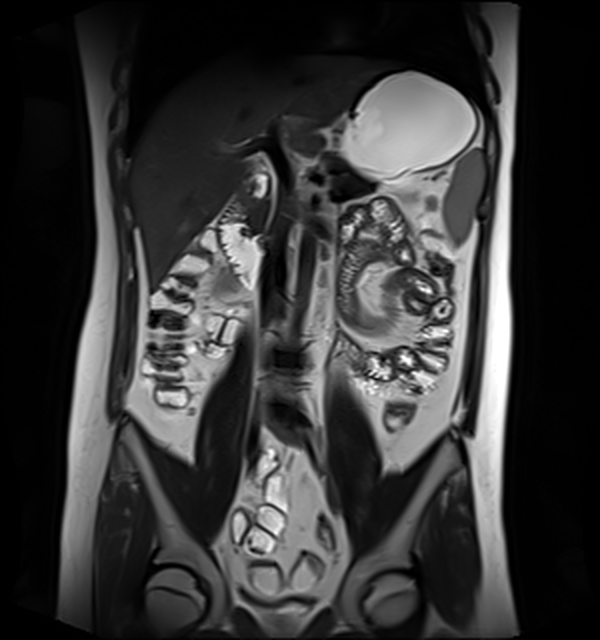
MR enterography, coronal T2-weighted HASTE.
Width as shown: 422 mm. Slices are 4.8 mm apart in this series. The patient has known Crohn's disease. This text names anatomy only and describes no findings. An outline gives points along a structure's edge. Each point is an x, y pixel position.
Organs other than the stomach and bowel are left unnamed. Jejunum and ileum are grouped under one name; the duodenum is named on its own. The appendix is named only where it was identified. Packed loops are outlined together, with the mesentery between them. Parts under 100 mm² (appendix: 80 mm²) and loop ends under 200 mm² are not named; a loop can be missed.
This slice shows the stomach to the left of the midline, the duodenum on both sides of the midline, the jejunum/ileum on both sides of the midline, the ascending colon to the right of the midline, the descending colon to the left of the midline and the sigmoid colon.
Bowel segments:
- Stomach: outline (406, 68) (429, 72) (459, 88) (473, 104) (479, 127) (471, 145) (451, 163) (427, 173) (410, 175) (401, 185) (384, 185) (364, 179) (342, 159) (336, 147) (336, 134) (364, 88) (388, 72)
- Duodenum: outline (254, 168) (263, 168) (269, 172) (271, 191) (263, 201) (259, 197) (250, 197) (243, 208) (247, 214) (245, 223) (254, 232) (261, 232) (265, 236) (259, 277) (255, 287) (248, 291) (238, 283) (218, 249) (216, 222) (232, 201) (242, 180); outline (354, 202) (359, 202) (367, 210) (367, 221) (345, 243) (338, 243) (336, 220)
- Jejunum/ileum: outline (234, 304) (243, 304) (247, 308) (247, 315) (243, 318) (229, 351) (221, 359) (210, 359) (201, 353) (194, 353) (188, 340) (206, 335) (202, 316) (210, 312) (225, 312) (226, 308); outline (266, 448) (275, 448) (281, 460) (289, 498) (287, 523) (271, 553) (246, 555) (230, 539) (230, 516) (240, 506) (253, 512) (264, 503) (262, 488) (254, 483) (254, 470); outline (376, 196) (387, 196) (399, 206) (409, 224) (415, 267) (425, 272) (439, 286) (441, 295) (451, 298) (455, 304) (451, 320) (453, 341) (447, 350) (449, 365) (439, 374) (435, 389) (425, 395) (408, 395) (393, 381) (387, 384) (383, 395) (366, 395) (354, 385) (346, 360) (332, 353) (332, 342) (338, 330) (345, 332) (364, 350) (385, 352) (396, 346) (413, 348) (418, 330) (426, 323) (423, 317) (410, 315) (403, 309) (388, 315) (382, 305) (382, 282) (396, 266) (381, 261) (370, 263) (361, 272) (355, 291) (361, 307) (374, 316) (389, 318) (389, 327) (379, 335) (364, 335) (346, 325) (336, 307) (336, 276) (344, 248) (354, 239) (358, 228) (368, 221) (364, 204)
- Ascending colon: outline (202, 228) (215, 228) (217, 253) (211, 258) (211, 267) (197, 280) (193, 292) (195, 309) (183, 328) (189, 334) (187, 341) (193, 353) (181, 366) (181, 375) (183, 385) (193, 399) (181, 409) (160, 409) (154, 405) (138, 373) (148, 343) (144, 334) (150, 329) (146, 325) (148, 290) (168, 273) (170, 266) (186, 250) (194, 247)
- Descending colon: outline (388, 402) (413, 402) (417, 406) (413, 419) (403, 427) (384, 425) (382, 416); outline (420, 216) (425, 216) (443, 234) (443, 255) (455, 266) (453, 295) (446, 293) (444, 280) (434, 275) (428, 267) (426, 252) (418, 239)
- Sigmoid colon: outline (300, 550) (309, 550) (325, 562) (323, 577) (311, 589) (284, 589) (273, 597) (264, 597) (248, 583) (248, 560) (271, 558) (279, 562) (287, 576); outline (320, 512) (325, 514) (333, 528) (333, 549) (326, 549) (316, 537) (316, 516)